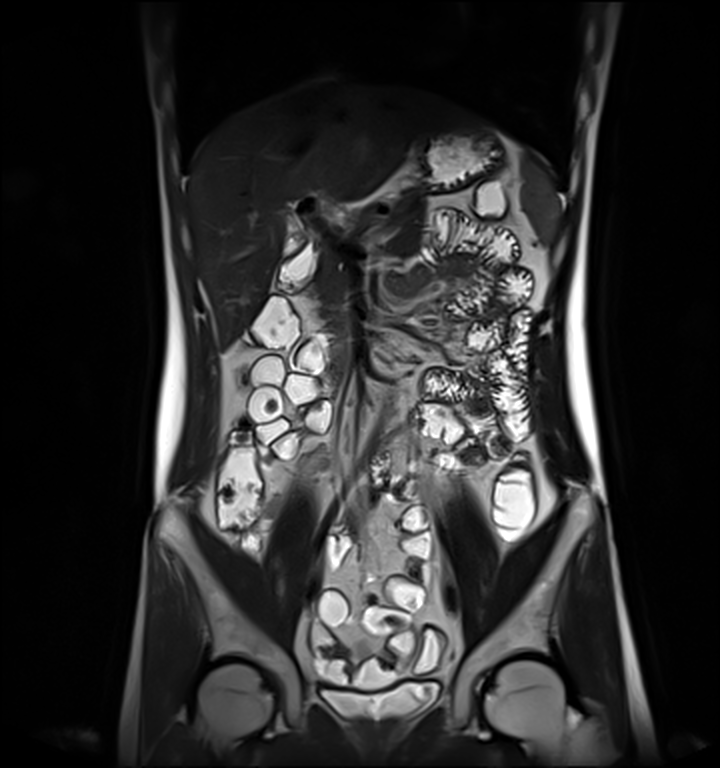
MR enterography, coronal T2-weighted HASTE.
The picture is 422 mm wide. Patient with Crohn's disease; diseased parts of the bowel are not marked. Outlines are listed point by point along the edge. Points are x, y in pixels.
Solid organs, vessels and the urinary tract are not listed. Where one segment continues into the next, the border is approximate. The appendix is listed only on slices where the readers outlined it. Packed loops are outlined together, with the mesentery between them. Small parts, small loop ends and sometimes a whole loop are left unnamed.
The stomach is seen at outline 466,128 485,128 495,134 505,148 507,165 491,179 476,181 461,191 432,195 418,181 418,152 430,136.
Duodenum: outline 304,240 313,240 317,244 319,269 303,291 284,295 274,287 276,268 280,260.
The jejunum/ileum lies in 5 separate regions: outline 316,332 331,336 327,375 335,382 333,423 323,435 308,433 291,461 274,459 262,463 252,424 244,415 252,389 246,370 264,354 287,356; outline 410,504 423,504 433,536 427,597 411,620 416,632 421,628 421,655 411,667 406,661 403,675 383,691 362,693 332,687 316,675 306,643 316,600 324,588 337,588 349,600 347,621 333,631 354,662 384,649 384,638 368,633 360,616 366,596 381,596 384,580 406,569 396,520; outline 344,514 349,518 355,541 341,565 330,569 324,559 324,538 330,526; outline 378,454 387,456 389,471 394,478 409,480 409,499 378,497 372,493 368,468; outline 440,206 459,208 472,218 499,222 509,228 519,240 521,263 535,278 527,302 533,314 527,384 531,433 515,446 509,461 464,469 455,475 432,465 430,452 436,444 420,435 412,421 412,408 420,399 418,382 428,366 469,366 480,356 464,345 465,325 452,325 439,317 433,321 424,319 446,289 439,277 409,299 392,299 382,289 382,270 407,270 414,260 422,259 420,250 430,243 426,226.
The cecum lies at outline 222,488 231,488 242,498 259,504 257,531 261,549 257,553 244,553 216,527 212,500 214,490.
The ascending colon appears in 2 parts: outline 240,416 249,420 259,452 259,465 265,480 265,493 259,503 242,497 231,487 214,489 216,464 224,449 226,434 232,422; outline 270,294 285,296 301,316 301,337 291,349 262,349 242,341 244,330.
The transverse colon lies at outline 492,178 501,180 505,189 502,187 501,193 491,203 474,213 470,202 476,186.
The descending colon appears in 2 parts: outline 502,188 509,198 507,217 499,221 480,219 476,214 491,204 502,193; outline 518,450 525,450 531,456 537,484 537,491 531,495 510,495 496,485 496,474.
Sigmoid colon, 2 separate parts: outline 426,622 439,626 447,634 447,647 435,673 414,675 410,668 422,655 422,624; outline 494,478 495,485 510,496 531,496 537,492 537,515 515,541 504,541 490,517.